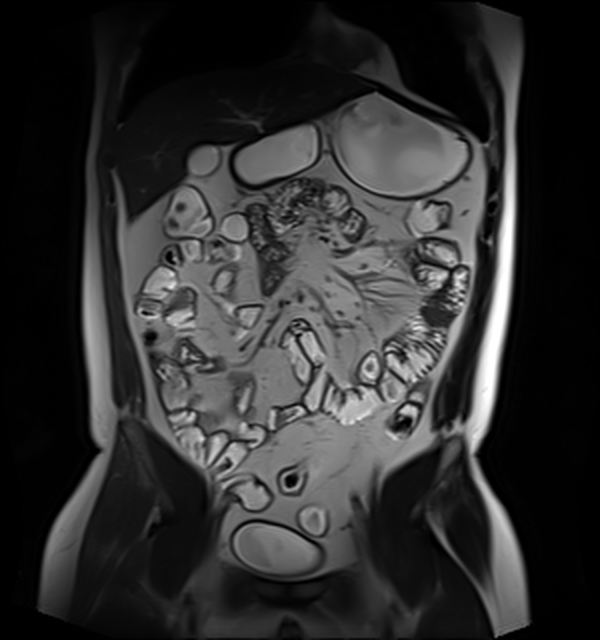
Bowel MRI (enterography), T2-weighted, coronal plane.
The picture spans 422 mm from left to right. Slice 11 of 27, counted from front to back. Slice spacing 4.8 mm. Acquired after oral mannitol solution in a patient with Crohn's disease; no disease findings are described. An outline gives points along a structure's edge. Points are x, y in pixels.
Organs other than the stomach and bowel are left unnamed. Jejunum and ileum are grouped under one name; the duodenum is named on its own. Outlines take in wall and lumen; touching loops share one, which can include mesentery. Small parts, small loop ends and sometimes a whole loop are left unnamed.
Seen on this image: the stomach on both sides, the small bowel on both sides, the transverse colon on both sides, the descending colon on the left side and the sigmoid colon on both sides.
The stomach occupies outline (368, 90) (383, 90) (401, 96) (463, 132) (471, 144) (471, 163) (465, 173) (453, 185) (421, 199) (388, 199) (360, 189) (338, 169) (334, 158) (325, 149) (313, 167) (261, 189) (242, 187) (230, 175) (228, 156) (236, 146) (300, 122) (313, 122) (323, 128) (330, 114).
Small bowel: outline (298, 176) (321, 178) (326, 184) (345, 188) (353, 205) (367, 218) (367, 229) (357, 243) (350, 243) (331, 217) (317, 207) (306, 207) (303, 221) (279, 236) (291, 250) (291, 255) (283, 262) (285, 277) (271, 297) (260, 293) (262, 266) (254, 246) (244, 241) (241, 255) (235, 262) (235, 285) (229, 299) (234, 304) (261, 304) (263, 311) (251, 331) (229, 345) (228, 338) (238, 326) (233, 319) (222, 317) (224, 310) (216, 301) (220, 296) (210, 287) (218, 266) (200, 261) (184, 263) (177, 268) (179, 285) (189, 286) (197, 294) (197, 317) (189, 339) (206, 356) (221, 356) (225, 360) (225, 369) (217, 373) (198, 373) (193, 367) (185, 368) (191, 380) (189, 395) (193, 398) (199, 394) (206, 412) (215, 412) (226, 400) (232, 399) (234, 388) (228, 381) (230, 372) (245, 372) (253, 378) (254, 420) (261, 420) (272, 406) (285, 406) (300, 399) (304, 386) (294, 377) (288, 352) (278, 345) (282, 332) (294, 318) (305, 318) (319, 336) (325, 350) (323, 369) (333, 381) (340, 386) (351, 384) (360, 358) (370, 350) (379, 354) (384, 340) (401, 330) (406, 318) (418, 313) (428, 293) (407, 269) (390, 259) (390, 254) (384, 251) (386, 242) (417, 242) (428, 236) (457, 242) (461, 263) (469, 268) (463, 307) (447, 330) (447, 343) (439, 361) (429, 373) (411, 382) (405, 399) (382, 405) (371, 417) (355, 425) (340, 425) (325, 413) (298, 419) (272, 433) (263, 445) (241, 462) (235, 473) (226, 475) (218, 485) (212, 472) (190, 459) (180, 447) (164, 415) (162, 382) (152, 369) (152, 358) (161, 354) (168, 359) (176, 343) (176, 332) (161, 319) (144, 321) (136, 317) (134, 300) (142, 280) (158, 265) (164, 246) (186, 238) (215, 238) (226, 214) (241, 212) (252, 202) (265, 202) (266, 196) (275, 192) (284, 180), not counting the area inside outline (228, 414) (237, 416) (237, 425) (235, 426) (235, 429) (233, 431) (230, 431) (229, 429) (216, 429) (223, 426) (228, 421).
Transverse colon, 2 separate parts: outline (180, 184) (193, 184) (203, 192) (215, 220) (209, 235) (185, 239) (170, 239) (164, 235) (164, 212) (174, 188); outline (422, 198) (449, 200) (453, 213) (451, 225) (447, 229) (421, 237) (412, 235) (406, 229) (404, 218) (410, 204).
The descending colon occupies outline (424, 376) (431, 378) (431, 401) (425, 409) (420, 409) (417, 401) (408, 403) (406, 396) (410, 393) (412, 382).
The sigmoid colon lies in 4 separate regions: outline (236, 472) (255, 472) (275, 494) (275, 499) (265, 511) (246, 513) (235, 499) (222, 493) (220, 482); outline (296, 462) (305, 464) (307, 468) (305, 489) (301, 495) (282, 495) (276, 487) (276, 474) (280, 468); outline (306, 504) (319, 504) (329, 510) (329, 529) (323, 537) (308, 535) (296, 525) (296, 512); outline (404, 400) (408, 404) (417, 402) (423, 415) (409, 437) (392, 439) (386, 433) (386, 420).